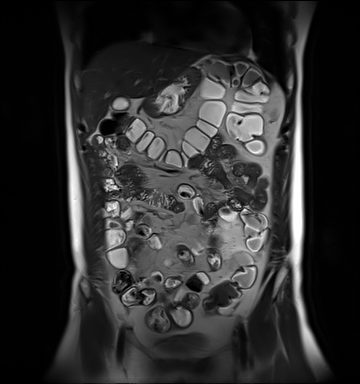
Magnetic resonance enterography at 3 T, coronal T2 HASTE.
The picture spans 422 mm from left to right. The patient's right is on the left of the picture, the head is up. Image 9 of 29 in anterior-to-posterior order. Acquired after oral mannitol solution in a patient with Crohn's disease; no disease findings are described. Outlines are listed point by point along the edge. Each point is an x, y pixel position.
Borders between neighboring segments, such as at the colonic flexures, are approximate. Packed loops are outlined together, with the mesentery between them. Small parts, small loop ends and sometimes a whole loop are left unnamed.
Seen on this image: the stomach, the small intestine on both sides of the midline, the cecum to the right of the midline, the ascending colon to the right of the midline, the transverse colon on both sides of the midline, the descending colon to the left of the midline and the sigmoid colon to the left of the midline.
Stomach and bowel:
- Stomach: outline 191,66 198,67 200,72 204,75 204,79 186,100 183,108 174,115 159,118 153,118 148,115 141,107 142,102
- Small intestine: outline 99,134 104,136 122,136 130,145 131,153 129,155 119,153 119,163 123,164 125,161 132,162 145,175 146,179 142,184 143,187 154,188 162,193 170,194 184,204 184,210 176,213 163,207 154,207 139,199 132,199 127,203 134,211 143,213 144,222 158,234 162,242 162,247 158,250 146,246 133,262 131,261 129,264 130,251 125,245 122,245 127,237 123,224 117,217 112,216 103,204 105,196 101,188 102,167 96,154 98,146 96,136, not counting the area inside outline 132,231 133,231 134,232 134,233 136,235 134,235 133,236 131,236 130,237 128,237 128,234 130,232 131,232; outline 127,267 136,277 148,277 151,272 155,270 160,271 165,277 180,276 183,282 176,292 179,297 191,291 186,286 186,282 191,276 198,271 204,271 208,274 210,281 197,293 197,305 191,309 193,315 191,324 183,329 172,328 167,332 159,333 150,329 144,319 146,313 158,305 158,301 152,305 123,305 119,296 112,290 112,280 117,270 124,270, not counting the area inside outline 152,283 161,284 164,290 164,293 158,294 157,291 151,286; outline 219,133 222,135 225,143 234,146 237,150 239,160 255,162 261,166 261,175 268,181 266,188 268,198 262,210 263,213 253,211 244,206 237,213 238,218 218,220 216,233 220,243 217,248 221,255 222,263 219,269 211,271 206,260 205,250 197,255 194,262 190,265 185,264 177,256 176,248 178,245 184,245 192,250 198,244 207,248 210,233 202,224 201,217 194,210 191,200 181,198 177,194 176,189 181,183 187,183 196,190 206,202 222,201 226,198 224,192 214,188 204,174 197,169 188,167 190,160 196,156 203,155 210,145 211,140
- Cecum: outline 121,245 128,249 130,259 128,265 124,269 116,269 109,264 106,258 106,252
- Ascending colon: outline 102,207 112,217 117,218 121,222 126,234 125,240 122,244 107,251 105,249 104,242 104,222 101,216
- Transverse colon: outline 209,55 219,55 234,60 241,59 259,71 262,78 269,86 271,93 268,102 261,106 261,115 264,121 262,134 253,135 249,140 241,143 227,133 223,122 216,134 211,138 205,152 188,158 187,167 181,168 168,165 162,161 153,160 144,153 138,152 134,144 123,134 111,133 104,135 99,132 99,123 108,117 112,112 126,112 143,120 149,130 164,140 168,150 175,149 179,151 185,131 195,124 198,119 199,108 206,102 200,93 201,85 206,80 205,75 201,72 198,65 201,60, not counting the area inside outline 233,86 235,86 236,88 232,95 233,99 230,108 227,111 227,105 222,99 226,93 226,89
- Descending colon: outline 244,207 253,212 264,214 268,218 269,236 266,244 258,252 249,250 245,244 246,235 243,229 243,223 239,219 239,211; outline 259,135 264,136 267,141 268,150 261,156 254,156 243,148 242,144 245,141 249,141 251,137
- Sigmoid colon: outline 233,251 245,251 253,257 257,267 256,279 251,287 243,289 240,297 230,305 221,308 215,314 208,315 202,306 203,299 209,294 213,287 230,279 234,269 230,265 228,259